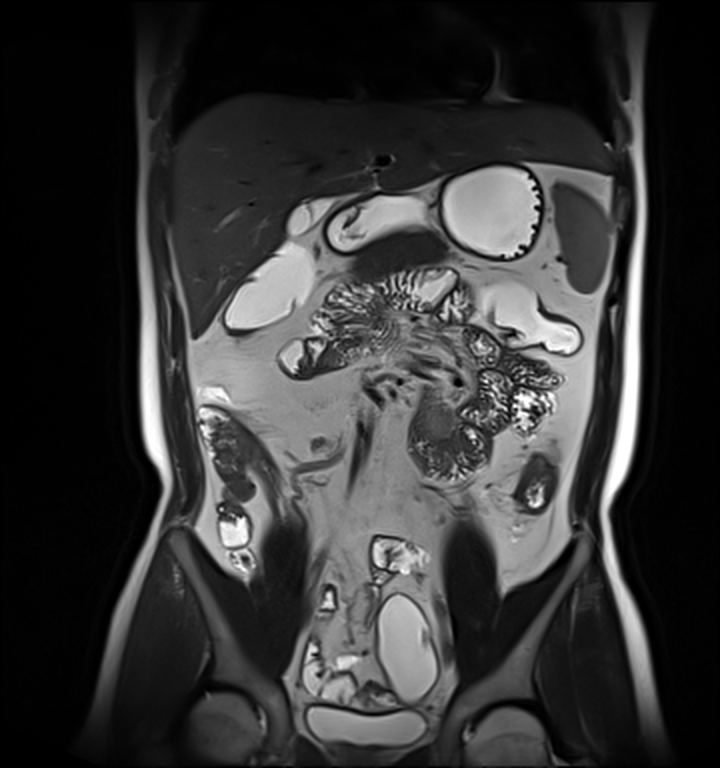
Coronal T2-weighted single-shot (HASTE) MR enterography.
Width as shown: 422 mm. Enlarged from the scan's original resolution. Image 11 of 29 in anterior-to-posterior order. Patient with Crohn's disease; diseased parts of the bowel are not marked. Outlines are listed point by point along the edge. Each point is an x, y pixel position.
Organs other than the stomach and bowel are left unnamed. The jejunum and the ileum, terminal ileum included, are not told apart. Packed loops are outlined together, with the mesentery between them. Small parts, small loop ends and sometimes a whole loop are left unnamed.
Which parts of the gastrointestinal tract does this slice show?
This slice shows the stomach, the small intestine (jejunum and ileum) on both sides of the midline, the ascending colon to the right of the midline, the transverse colon on both sides of the midline, the descending colon to the left of the midline and the sigmoid colon.
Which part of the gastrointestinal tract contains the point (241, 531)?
Small intestine (jejunum and ileum).
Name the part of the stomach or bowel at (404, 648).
Sigmoid colon.
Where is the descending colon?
Outline (550, 438) (559, 440) (559, 487) (539, 515) (520, 513) (514, 505) (514, 484) (520, 477) (524, 462) (532, 454) (543, 452); outline (538, 298) (548, 312) (569, 318) (581, 330) (581, 347) (573, 355) (554, 355) (541, 345) (528, 345) (540, 317).
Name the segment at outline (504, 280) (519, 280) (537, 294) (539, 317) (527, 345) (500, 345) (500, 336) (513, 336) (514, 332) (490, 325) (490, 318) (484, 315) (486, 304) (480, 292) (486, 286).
Transverse colon.
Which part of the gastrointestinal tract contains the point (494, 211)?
Stomach.